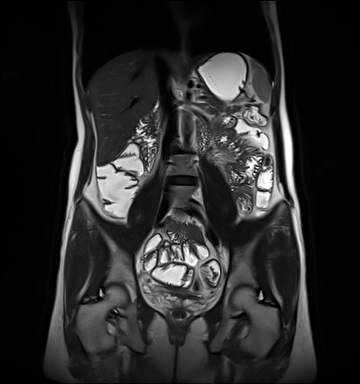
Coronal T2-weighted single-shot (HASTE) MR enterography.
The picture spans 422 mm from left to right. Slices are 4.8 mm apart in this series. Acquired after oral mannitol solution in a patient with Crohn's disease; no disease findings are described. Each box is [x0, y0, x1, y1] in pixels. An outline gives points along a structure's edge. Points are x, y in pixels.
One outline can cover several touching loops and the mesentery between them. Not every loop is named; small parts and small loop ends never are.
The slice passes through the stomach on the left side, the duodenum, the small intestine (jejunum and ileum) on both sides, the cecum on the right side, the ascending colon on the right side, the transverse colon on both sides, the descending colon on the left side and the sigmoid colon on both sides.
The stomach occupies box [196, 51, 248, 105].
The duodenum lies in 2 separate regions: box [132, 102, 159, 172]; box [196, 116, 207, 132].
The small intestine (jejunum and ileum) appears in 3 parts: box [141, 216, 209, 272]; box [199, 129, 210, 151]; outline 221,113 233,115 236,118 233,128 236,135 245,145 260,149 266,155 255,178 252,193 253,207 246,214 240,213 236,200 230,190 224,167 229,156 223,151 218,151 214,144 213,138 217,131 213,127 210,117.
Cecum: outline 105,203 112,206 113,212 117,214 123,214 125,216 122,218 110,216 103,210 103,204.
The ascending colon lies at box [95, 143, 144, 215].
Transverse colon, 2 separate parts: outline 131,142 134,142 138,146 139,150 137,153 128,152 128,148; outline 248,105 256,105 252,107 253,120 261,126 260,129 268,137 268,147 266,150 245,144 235,131 236,121.
The descending colon lies in 2 separate regions: box [253, 106, 267, 126]; box [255, 156, 273, 216].
The sigmoid colon lies at box [150, 259, 221, 291].